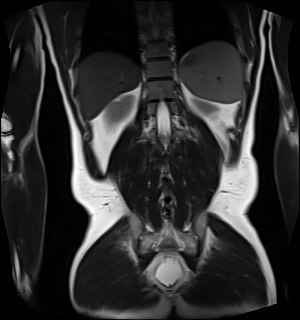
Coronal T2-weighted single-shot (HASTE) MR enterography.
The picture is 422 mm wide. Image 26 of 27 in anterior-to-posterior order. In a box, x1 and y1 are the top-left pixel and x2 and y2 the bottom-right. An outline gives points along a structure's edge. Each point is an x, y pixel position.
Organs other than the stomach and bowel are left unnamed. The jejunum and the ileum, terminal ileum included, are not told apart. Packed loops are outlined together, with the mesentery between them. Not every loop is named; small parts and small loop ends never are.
Rectum: box x1=154 y1=256 x2=184 y2=288.